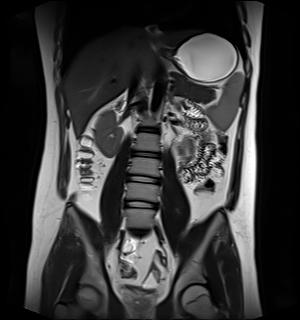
Coronal T2-weighted single-shot (HASTE) MR enterography.
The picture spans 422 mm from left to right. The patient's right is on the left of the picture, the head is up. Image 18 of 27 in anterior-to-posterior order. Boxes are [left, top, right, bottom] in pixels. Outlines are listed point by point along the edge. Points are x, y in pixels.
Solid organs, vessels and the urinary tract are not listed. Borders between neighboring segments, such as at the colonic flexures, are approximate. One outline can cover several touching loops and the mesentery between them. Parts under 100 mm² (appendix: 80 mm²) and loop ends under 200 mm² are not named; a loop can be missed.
Seen on this image: the stomach to the left of the midline, the duodenum to the right of the midline, the small bowel on both sides of the midline, the ascending colon to the right of the midline, the descending colon to the left of the midline and the sigmoid colon.
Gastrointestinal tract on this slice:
- Stomach: box [173, 32, 238, 83]
- Duodenum: box [113, 90, 128, 115]
- Small bowel: box [118, 238, 137, 268]; box [178, 99, 224, 185]
- Ascending colon: box [75, 131, 94, 191]
- Descending colon: outline 209,178 215,184 214,192 205,192 197,195 194,194 193,190 197,186 202,185; box [217, 133, 228, 156]
- Sigmoid colon: box [120, 267, 137, 279]; box [142, 262, 160, 289]; outline 156,250 159,250 166,256 166,267 164,267 161,264 159,258 155,255